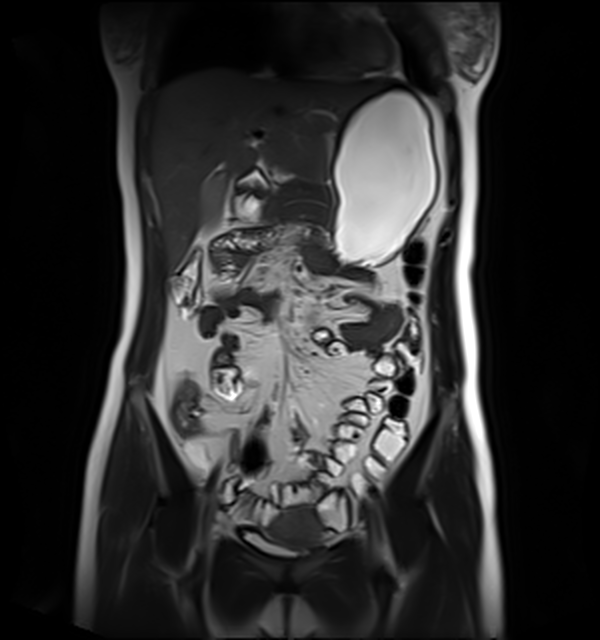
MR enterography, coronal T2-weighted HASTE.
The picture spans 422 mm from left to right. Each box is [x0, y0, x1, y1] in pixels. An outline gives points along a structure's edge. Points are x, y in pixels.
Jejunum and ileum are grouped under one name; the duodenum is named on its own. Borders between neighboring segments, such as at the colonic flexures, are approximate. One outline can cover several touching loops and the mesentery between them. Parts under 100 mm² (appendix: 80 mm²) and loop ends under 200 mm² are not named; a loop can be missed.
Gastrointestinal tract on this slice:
- Stomach: box [232, 188, 265, 223]; box [330, 86, 439, 267]
- Duodenum: box [234, 166, 269, 191]; box [302, 228, 323, 243]
- Small bowel: box [184, 440, 209, 469]; outline 234,228 273,228 279,232 277,243 253,258 239,284 258,292 277,292 277,313 271,321 264,321 257,309 242,307 239,317 226,317 219,324 217,333 204,339 198,333 196,312 204,304 214,303 214,290 231,292 236,287 224,285 212,271 208,244 212,238; box [210, 332, 245, 401]; outline 350,296 363,296 376,302 397,302 407,316 407,323 401,328 403,333 400,329 383,346 386,352 391,352 393,344 393,351 403,360 403,373 395,378 395,391 385,402 385,411 371,420 357,442 355,457 333,482 333,487 313,505 284,509 267,527 240,525 232,521 220,509 216,499 220,484 228,476 253,476 249,489 262,498 268,497 272,482 285,484 305,480 310,470 294,461 292,428 301,424 309,434 303,447 325,454 332,439 332,426 344,411 342,400 361,396 368,389 368,380 374,372 372,360 363,351 332,357 310,339 310,332 318,326 329,328 339,338 338,326 342,322 365,322 368,319 368,310 361,303 352,303; outline 302,244 319,244 344,266 371,270 375,274 375,283 358,283 348,279 343,273 320,275 308,271 304,258 298,253
- Appendix: outline 234,426 241,432 241,457 230,471 226,465 230,461 230,436 210,435 208,432 228,428 231,430
- Cecum: box [168, 404, 203, 439]
- Ascending colon: box [170, 378, 199, 407]
- Transverse colon: box [170, 246, 203, 317]; outline 410,368 415,370 415,391 409,398 409,411 405,417 388,415 388,402 396,395 398,387 396,380; box [402, 238, 427, 289]
- Descending colon: outline 408,304 417,308 417,321 421,324 421,345 417,352 421,363 417,366 417,373 413,367 404,371 404,360 394,351 394,340 404,333 404,326 408,323
- Sigmoid colon: box [240, 438, 267, 475]; outline 386,414 405,418 409,426 409,441 387,473 379,481 367,484 363,495 355,502 351,527 343,533 330,531 322,525 316,513 316,502 332,488 345,488 350,474 362,469 362,460 370,451 370,440